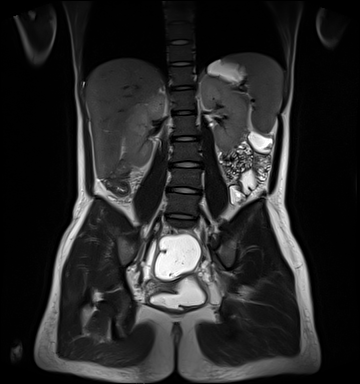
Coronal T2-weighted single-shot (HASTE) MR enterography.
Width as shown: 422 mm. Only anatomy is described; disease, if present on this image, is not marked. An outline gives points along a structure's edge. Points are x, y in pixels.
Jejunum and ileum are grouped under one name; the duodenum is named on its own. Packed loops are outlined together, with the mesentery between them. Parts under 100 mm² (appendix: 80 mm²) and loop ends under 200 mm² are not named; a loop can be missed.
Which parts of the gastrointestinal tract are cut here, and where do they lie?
Seen on this image: the stomach on the left side, the small intestine (jejunum and ileum) on the left side, the ascending colon on the right side, the descending colon on the left side, the sigmoid colon and the rectum.
Stomach: outline (216, 59) (236, 62) (243, 66) (246, 71) (244, 80) (239, 85) (234, 85) (217, 76) (208, 74) (206, 71) (208, 64).
The small intestine (jejunum and ileum) lies at outline (242, 140) (246, 140) (254, 153) (261, 156) (269, 156) (269, 169) (265, 180) (261, 183) (253, 166) (241, 171) (235, 181) (230, 181) (226, 178) (219, 163) (219, 153) (231, 151).
The ascending colon occupies outline (121, 159) (124, 161) (124, 163) (129, 169) (127, 180) (130, 186) (130, 190) (126, 196) (117, 198) (106, 190) (101, 183) (101, 180) (110, 175).
The descending colon lies in 2 separate regions: outline (252, 167) (256, 172) (257, 186) (240, 204) (231, 204) (229, 201) (228, 186) (237, 181) (241, 172); outline (251, 130) (273, 137) (273, 144) (269, 154) (256, 153) (251, 149) (247, 141) (247, 134).
The sigmoid colon lies at outline (178, 233) (189, 233) (198, 240) (202, 252) (196, 267) (191, 271) (178, 267) (169, 268) (156, 265) (153, 267) (153, 260) (158, 252) (159, 240) (165, 235).
The rectum occupies outline (155, 266) (169, 269) (178, 268) (193, 273) (207, 294) (206, 302) (201, 306) (188, 307) (182, 311) (173, 311) (152, 306) (147, 300) (148, 297) (156, 291) (170, 292) (172, 283) (155, 277) (153, 273).